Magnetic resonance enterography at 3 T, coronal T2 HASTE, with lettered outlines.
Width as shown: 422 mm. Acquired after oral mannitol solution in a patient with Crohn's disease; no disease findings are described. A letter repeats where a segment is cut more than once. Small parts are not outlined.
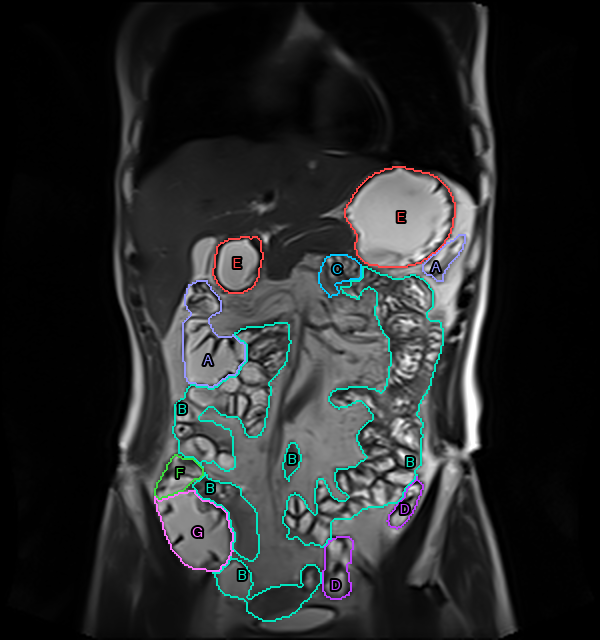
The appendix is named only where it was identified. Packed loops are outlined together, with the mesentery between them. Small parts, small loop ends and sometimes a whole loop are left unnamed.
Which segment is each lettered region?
A: transverse colon
B: small intestine
C: duodenum
D: sigmoid colon
E: stomach
F: ascending colon
G: cecum